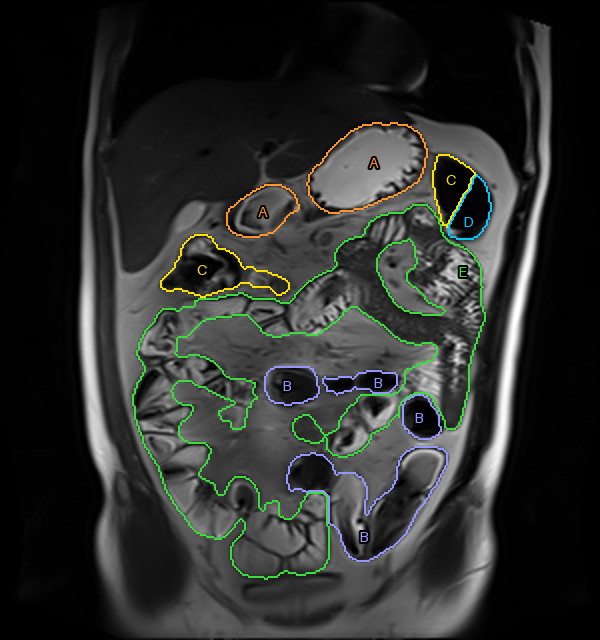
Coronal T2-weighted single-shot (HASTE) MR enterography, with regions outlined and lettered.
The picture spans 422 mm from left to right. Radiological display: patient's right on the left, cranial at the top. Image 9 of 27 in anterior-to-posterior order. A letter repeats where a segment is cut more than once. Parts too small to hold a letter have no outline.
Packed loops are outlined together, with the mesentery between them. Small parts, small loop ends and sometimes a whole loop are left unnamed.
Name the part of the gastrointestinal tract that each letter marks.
A: stomach
B: sigmoid colon
C: transverse colon
D: descending colon
E: small bowel